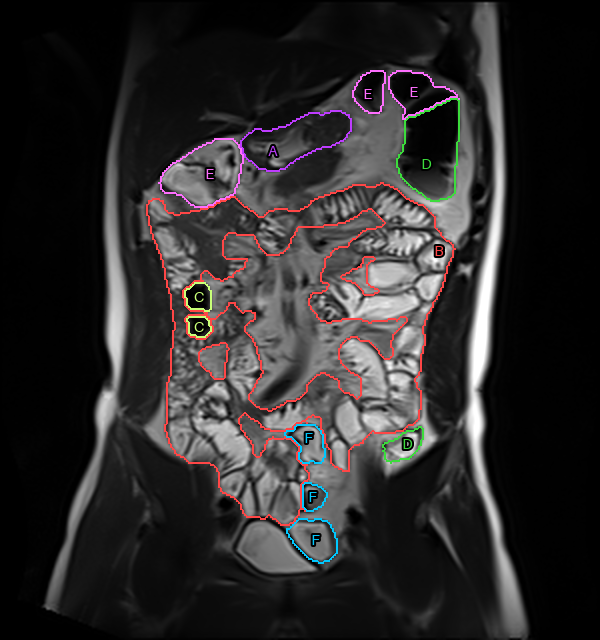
Magnetic resonance enterography at 3 T, coronal T2 HASTE, with lettered outlines.
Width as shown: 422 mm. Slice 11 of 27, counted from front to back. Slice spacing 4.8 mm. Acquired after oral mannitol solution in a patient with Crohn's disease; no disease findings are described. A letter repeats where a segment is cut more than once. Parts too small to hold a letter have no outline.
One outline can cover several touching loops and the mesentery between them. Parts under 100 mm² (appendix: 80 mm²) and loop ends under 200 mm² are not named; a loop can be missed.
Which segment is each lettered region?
A: stomach
B: small intestine
C: ascending colon
D: descending colon
E: transverse colon
F: sigmoid colon